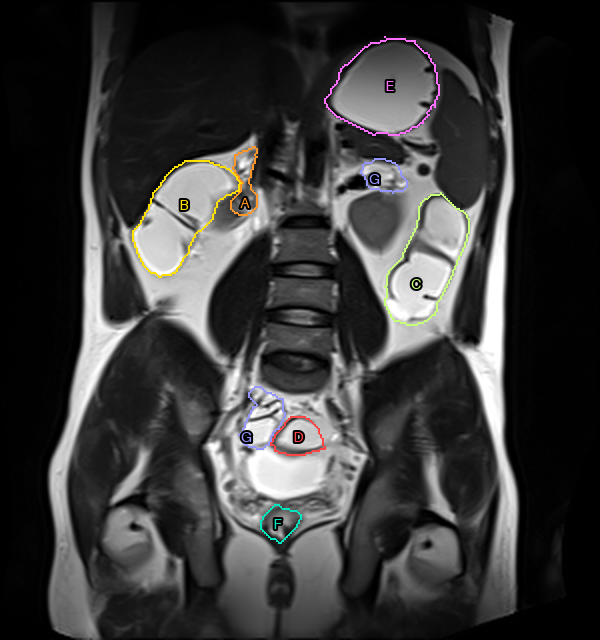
Bowel MRI (enterography), T2-weighted, coronal plane, with regions outlined and lettered.
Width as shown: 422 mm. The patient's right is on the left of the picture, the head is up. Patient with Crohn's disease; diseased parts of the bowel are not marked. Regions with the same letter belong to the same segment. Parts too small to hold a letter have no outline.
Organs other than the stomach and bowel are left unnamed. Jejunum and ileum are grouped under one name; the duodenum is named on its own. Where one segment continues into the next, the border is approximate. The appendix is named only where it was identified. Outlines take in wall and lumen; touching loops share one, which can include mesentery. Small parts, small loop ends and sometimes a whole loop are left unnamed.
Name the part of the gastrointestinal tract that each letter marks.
A: duodenum
B: ascending colon
C: descending colon
D: sigmoid colon
E: stomach
F: rectum
G: small bowel